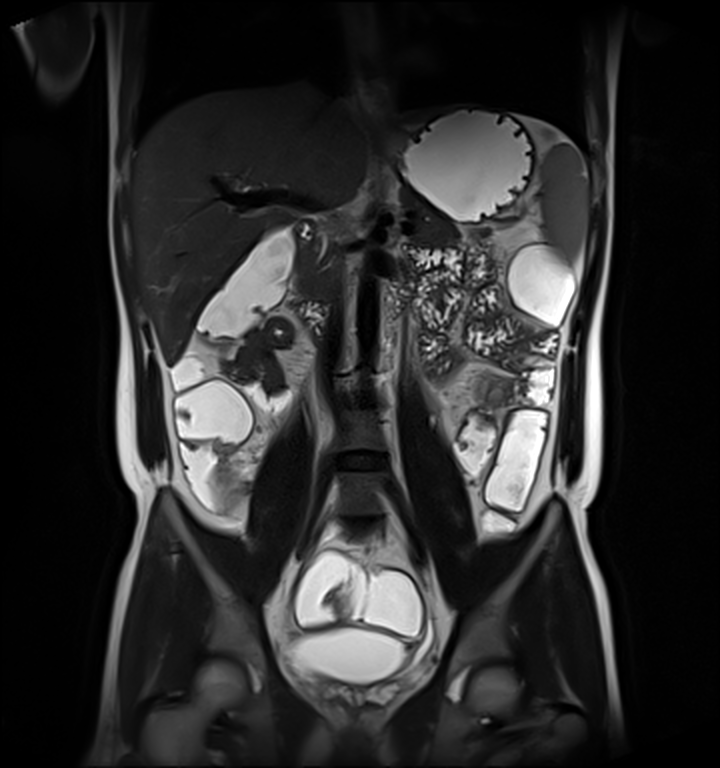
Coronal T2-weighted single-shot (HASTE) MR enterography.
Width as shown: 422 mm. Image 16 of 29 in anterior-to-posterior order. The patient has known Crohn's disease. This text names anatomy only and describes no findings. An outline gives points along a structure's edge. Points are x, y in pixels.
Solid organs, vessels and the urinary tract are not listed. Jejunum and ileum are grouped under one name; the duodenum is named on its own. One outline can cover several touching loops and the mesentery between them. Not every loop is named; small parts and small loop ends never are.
This slice shows the stomach to the left of the midline, the duodenum on both sides of the midline, the jejunum/ileum on both sides of the midline, the cecum to the right of the midline, the ascending colon to the right of the midline, the descending colon to the left of the midline and the sigmoid colon on both sides of the midline.
Stomach: outline 454,106 485,106 511,114 529,130 535,144 535,169 525,193 509,209 477,225 450,221 402,185 396,175 396,162 408,138 436,114.
The duodenum appears in 3 parts: outline 296,298 315,298 329,304 325,329 319,339 312,339 298,321 290,305; outline 302,218 313,222 315,233 309,241 298,243 294,235 294,222; outline 410,278 415,285 407,307 395,321 386,323 382,312 386,307 388,286 401,284.
The jejunum/ileum appears in 2 parts: outline 278,316 285,318 295,332 287,349 275,350 291,390 291,401 279,413 264,413 222,375 220,362 266,320; outline 476,240 491,246 509,305 536,330 557,330 559,351 555,360 557,383 549,405 512,405 502,409 497,414 499,437 491,461 477,479 468,479 452,453 454,436 464,414 478,405 478,380 484,374 497,376 504,372 462,345 462,320 456,319 449,337 463,356 461,365 445,383 438,385 426,377 416,345 418,322 410,311 416,278 412,260 404,253 402,244 445,246.
The cecum occupies outline 210,446 219,446 227,452 229,461 225,467 235,480 231,503 221,513 208,511 196,501 180,463 186,450 205,450.
Ascending colon, 2 separate parts: outline 184,356 199,358 208,376 221,376 249,400 255,412 255,427 249,439 235,451 228,453 219,445 210,445 205,449 190,447 181,457 178,455 170,368; outline 288,226 293,226 297,240 297,259 283,301 233,345 202,345 194,324 206,300 260,238.
The descending colon appears in 2 parts: outline 514,408 549,410 549,435 531,497 515,529 486,533 480,525 480,516 486,509 482,488 502,435 504,416; outline 530,242 551,246 575,274 577,289 565,321 557,329 536,329 510,303 506,268 514,252.
The sigmoid colon occupies outline 326,548 343,550 366,566 395,566 409,572 427,606 427,623 419,637 404,639 357,623 325,631 298,629 290,611 292,586 314,556.